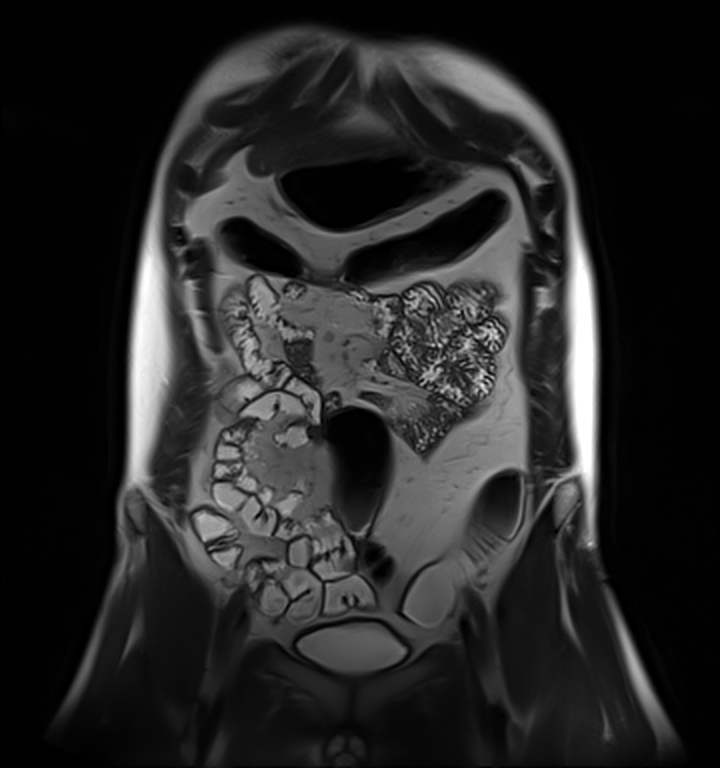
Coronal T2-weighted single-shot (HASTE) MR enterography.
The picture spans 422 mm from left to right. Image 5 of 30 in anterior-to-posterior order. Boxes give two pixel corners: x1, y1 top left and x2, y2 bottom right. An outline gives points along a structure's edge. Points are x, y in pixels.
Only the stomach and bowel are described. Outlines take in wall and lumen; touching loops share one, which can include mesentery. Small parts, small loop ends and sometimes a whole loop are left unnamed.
The stomach lies at box x1=276 y1=144 x2=463 y2=233.
The small bowel appears in 2 parts: outline 254,274 265,276 278,292 288,280 311,284 305,299 281,298 281,315 296,326 311,326 315,330 311,363 321,380 321,391 339,392 343,405 325,416 323,437 299,449 282,449 274,443 274,434 284,423 279,415 262,423 245,444 247,467 278,494 305,488 305,499 295,512 296,520 322,508 335,512 341,527 355,542 359,571 377,592 379,605 375,611 350,611 307,623 287,617 274,621 258,611 237,573 224,571 206,555 190,527 188,514 192,508 212,503 208,474 214,461 214,442 218,432 232,421 232,416 220,409 218,398 224,386 242,373 238,354 222,327 218,304 230,286 241,284, excluding the area inside outline 254,322 271,328 277,334 283,346 285,359 270,359 264,355 262,340 and outline 232,516 235,516 252,536 262,540 277,540 281,542 283,544 283,553 281,555 254,555 247,561 242,561 244,548 240,543 240,530 234,523; outline 420,280 433,280 442,286 458,280 491,280 501,290 495,309 509,324 505,345 495,358 497,377 491,395 473,419 452,427 425,459 396,435 388,422 419,412 426,405 426,394 409,381 372,379 366,362 377,358 386,342 372,329 372,312 342,291 361,288 387,294 401,292.
The transverse colon occupies outline 484,188 501,188 511,200 511,211 507,221 469,257 449,267 412,273 371,289 334,289 248,269 232,261 216,239 216,224 226,216 241,214 291,244 316,270 333,272 352,248 419,228.
The descending colon lies in 2 separate regions: box x1=396 y1=556 x2=465 y2=627; box x1=464 y1=468 x2=525 y2=561.
The sigmoid colon lies at outline 346,406 379,414 393,442 391,481 371,530 371,539 395,560 397,585 391,589 378,589 360,569 356,542 344,529 334,503 334,464 324,426.